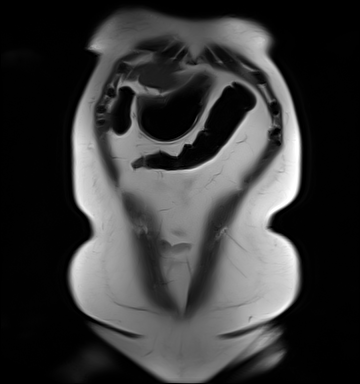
Magnetic resonance enterography at 3 T, coronal T2 HASTE: 5 images, anterior to posterior.
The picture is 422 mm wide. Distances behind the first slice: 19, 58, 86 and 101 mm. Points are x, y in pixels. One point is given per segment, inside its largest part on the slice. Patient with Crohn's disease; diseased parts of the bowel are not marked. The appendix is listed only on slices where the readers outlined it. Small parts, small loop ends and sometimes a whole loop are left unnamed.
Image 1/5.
Stomach (165, 118), small intestine (166, 247), transverse colon (226, 115).
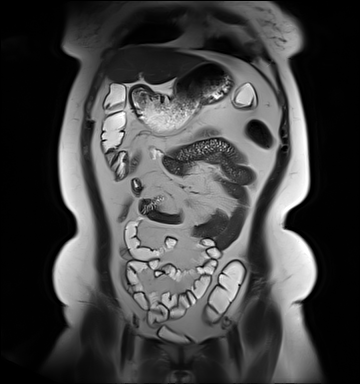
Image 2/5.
Stomach (209, 82), small intestine (215, 254), transverse colon (115, 121), descending colon (255, 129), sigmoid colon (233, 274).
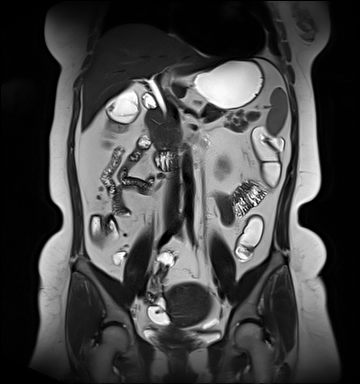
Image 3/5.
Stomach (233, 84), duodenum (164, 161), small intestine (146, 187), cecum (97, 232), ascending colon (124, 109), descending colon (265, 146), sigmoid colon (167, 258).
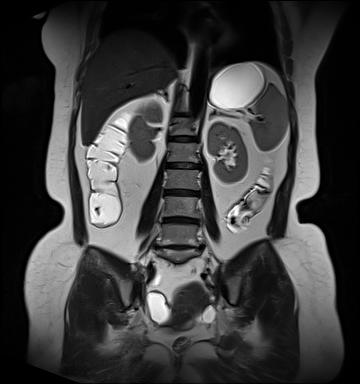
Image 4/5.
Stomach (236, 86), ascending colon (102, 158), descending colon (237, 217), sigmoid colon (159, 311), rectum (181, 343).
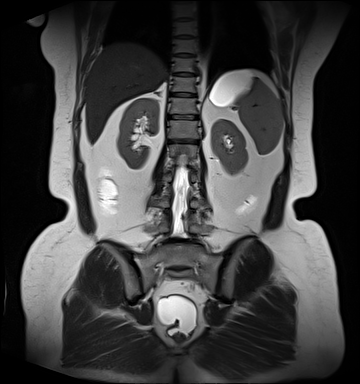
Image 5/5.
Stomach (230, 87), ascending colon (107, 189), descending colon (248, 205), sigmoid colon (169, 308), rectum (182, 328).
In order along the tract: stomach (images 1, 2, 3, 4 and 5); duodenum (image 3); small intestine (images 1, 2 and 3); cecum (image 3); ascending colon (images 3, 4 and 5); transverse colon (images 1 and 2); descending colon (images 2, 3, 4 and 5); sigmoid colon (images 2, 3, 4 and 5); rectum (images 4 and 5).